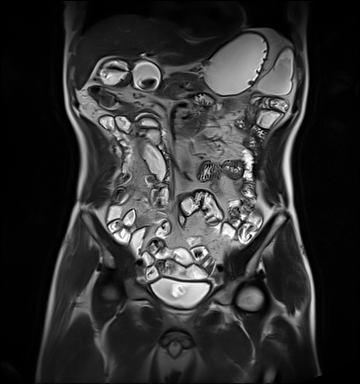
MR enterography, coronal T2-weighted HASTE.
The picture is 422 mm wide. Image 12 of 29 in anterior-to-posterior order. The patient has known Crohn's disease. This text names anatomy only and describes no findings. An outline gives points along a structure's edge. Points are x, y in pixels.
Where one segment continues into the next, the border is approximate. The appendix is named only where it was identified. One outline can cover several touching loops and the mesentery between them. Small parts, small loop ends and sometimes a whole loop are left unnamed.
The slice passes through the stomach on both sides of the midline, the duodenum on both sides of the midline, the small intestine (jejunum and ileum) on both sides of the midline, the transverse colon on both sides of the midline, the descending colon to the left of the midline and the sigmoid colon.
The stomach lies in 2 separate regions: outline (108, 57) (123, 58) (128, 61) (132, 86) (130, 83) (125, 88) (121, 86) (115, 87) (99, 81) (96, 76) (97, 67) (102, 59); outline (249, 30) (261, 33) (268, 42) (268, 54) (262, 69) (253, 84) (242, 93) (220, 96) (209, 89) (200, 78) (199, 69) (201, 63) (225, 42) (237, 34).
Duodenum, 2 separate parts: outline (138, 58) (148, 59) (158, 65) (161, 69) (162, 78) (157, 88) (139, 90) (133, 87) (130, 65); outline (199, 92) (206, 92) (210, 94) (214, 98) (214, 102) (203, 109) (205, 120) (204, 127) (194, 134) (189, 134) (184, 129) (184, 126) (194, 118) (197, 108) (194, 98).
The small intestine (jejunum and ileum) lies in 3 separate regions: outline (125, 103) (136, 104) (142, 109) (148, 109) (155, 113) (161, 128) (165, 132) (164, 143) (169, 154) (167, 162) (170, 176) (168, 182) (169, 200) (160, 209) (169, 220) (171, 230) (164, 241) (172, 249) (176, 247) (188, 249) (189, 246) (191, 256) (209, 275) (203, 279) (187, 280) (160, 276) (152, 281) (148, 281) (145, 277) (142, 260) (128, 244) (117, 241) (107, 228) (105, 214) (115, 188) (115, 179) (121, 162) (115, 157) (111, 149) (115, 142) (113, 136) (99, 124) (98, 118) (101, 115) (112, 114) (112, 112) (118, 111), minus the area inside outline (132, 137) (141, 139) (139, 153) (148, 171) (148, 173) (143, 177) (144, 183) (149, 188) (146, 201) (150, 207) (158, 210) (153, 219) (153, 223) (156, 225) (154, 235) (148, 241) (143, 250) (142, 249) (149, 227) (147, 225) (138, 225) (137, 211) (134, 208) (130, 208) (125, 212) (123, 212) (122, 208) (122, 206) (130, 197) (128, 185) (133, 178) (132, 166) (134, 150) (131, 143); outline (253, 92) (266, 97) (283, 98) (287, 102) (288, 107) (283, 117) (269, 130) (261, 145) (254, 169) (257, 194) (255, 207) (240, 224) (236, 237) (229, 239) (216, 233) (210, 227) (213, 228) (228, 218) (228, 203) (233, 199) (239, 198) (240, 193) (233, 180) (225, 174) (220, 175) (217, 187) (213, 190) (210, 187) (209, 181) (200, 181) (197, 178) (197, 172) (204, 161) (219, 165) (226, 160) (235, 160) (241, 157) (244, 134) (235, 127) (234, 120) (242, 115) (247, 106) (241, 102) (241, 99) (244, 96) (249, 96); outline (228, 97) (232, 97) (239, 104) (239, 107) (236, 110) (222, 110) (219, 107) (207, 108) (215, 102) (215, 99) (219, 103).
The transverse colon appears in 2 parts: outline (96, 83) (101, 88) (113, 91) (117, 95) (122, 102) (121, 107) (118, 110) (108, 111) (101, 108) (88, 94) (87, 88); outline (285, 46) (290, 46) (295, 52) (291, 91) (281, 96) (263, 95) (253, 89) (253, 85) (273, 65) (277, 54).
The descending colon is seen at outline (255, 208) (259, 208) (263, 213) (262, 223) (257, 229) (254, 229) (246, 222) (246, 218).
Sigmoid colon, 3 separate parts: outline (200, 188) (206, 188) (215, 197) (224, 213) (225, 219) (213, 227) (208, 226) (205, 223) (204, 214) (199, 210) (186, 219) (184, 225) (181, 225) (178, 222) (180, 212) (178, 195) (181, 192); outline (191, 235) (201, 236) (204, 239) (203, 244) (213, 256) (217, 267) (217, 272) (214, 275) (208, 274) (190, 253) (190, 246) (185, 242) (185, 238); outline (244, 221) (255, 231) (255, 234) (246, 243) (241, 243) (238, 237) (238, 229).